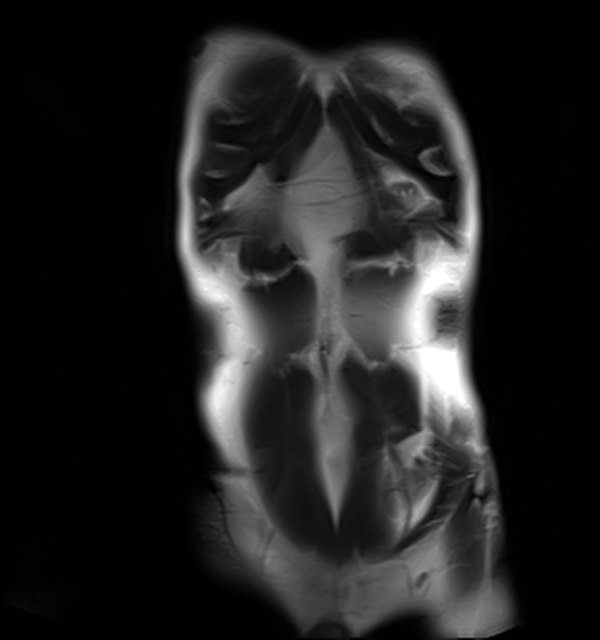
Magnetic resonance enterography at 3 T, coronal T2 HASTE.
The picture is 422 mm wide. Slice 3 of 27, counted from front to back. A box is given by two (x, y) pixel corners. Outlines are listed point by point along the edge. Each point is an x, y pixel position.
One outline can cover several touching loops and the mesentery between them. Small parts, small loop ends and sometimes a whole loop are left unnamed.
This image shows no part of the stomach, small intestine, colon or rectum.